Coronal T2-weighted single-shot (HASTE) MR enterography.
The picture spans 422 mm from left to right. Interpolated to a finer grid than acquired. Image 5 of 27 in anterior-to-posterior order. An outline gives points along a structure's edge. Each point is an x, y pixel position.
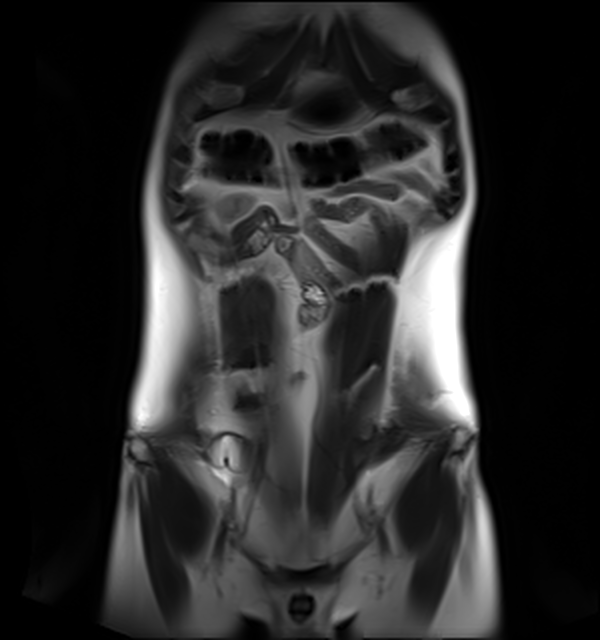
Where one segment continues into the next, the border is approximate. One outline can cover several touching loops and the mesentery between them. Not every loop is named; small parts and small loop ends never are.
Bowel segments:
- Stomach: outline (326, 88) (335, 88) (351, 96) (355, 100) (355, 111) (345, 121) (331, 127) (318, 127) (302, 121) (294, 111) (296, 106) (306, 96)
- Small intestine: outline (232, 194) (251, 196) (254, 206) (271, 206) (280, 222) (295, 224) (299, 228) (295, 237) (301, 238) (317, 256) (323, 269) (339, 280) (339, 287) (325, 290) (329, 307) (323, 321) (313, 327) (298, 323) (302, 286) (286, 265) (286, 258) (276, 253) (271, 245) (255, 257) (240, 259) (237, 265) (214, 263) (204, 255) (217, 256) (220, 250) (226, 253) (225, 245) (216, 243) (213, 237) (202, 237) (196, 228) (215, 228) (218, 234) (227, 238) (240, 218) (233, 223) (224, 223) (214, 213) (214, 204); outline (222, 432) (233, 432) (251, 444) (251, 455) (243, 469) (220, 469) (210, 465) (202, 457) (196, 443) (198, 434) (217, 436); outline (412, 168) (419, 170) (431, 188) (431, 199) (415, 189) (410, 189) (405, 183) (405, 191) (395, 201) (382, 199) (365, 191) (356, 191) (353, 194) (367, 198) (385, 210) (387, 225) (381, 231) (372, 225) (367, 213) (349, 223) (317, 218) (330, 234) (357, 254) (361, 270) (359, 273) (342, 265) (304, 233) (306, 220) (314, 215) (310, 205) (312, 200) (321, 198) (330, 204) (339, 204) (346, 199) (328, 197) (326, 192) (330, 188) (350, 182) (391, 184) (396, 180) (384, 179) (384, 174) (409, 172)
- Transverse colon: outline (208, 130) (224, 136) (236, 130) (249, 130) (263, 136) (273, 150) (279, 185) (236, 185) (202, 175) (198, 170) (208, 163) (208, 154) (200, 149) (200, 136); outline (384, 122) (401, 122) (421, 132) (427, 138) (427, 145) (403, 161) (368, 167) (347, 183) (317, 189) (308, 189) (300, 183) (300, 168) (292, 161) (286, 147) (288, 144) (315, 144) (338, 136) (361, 140) (366, 130)